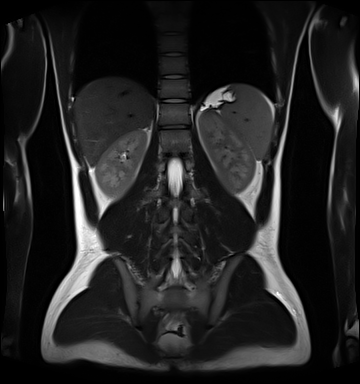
Coronal T2-weighted single-shot (HASTE) MR enterography.
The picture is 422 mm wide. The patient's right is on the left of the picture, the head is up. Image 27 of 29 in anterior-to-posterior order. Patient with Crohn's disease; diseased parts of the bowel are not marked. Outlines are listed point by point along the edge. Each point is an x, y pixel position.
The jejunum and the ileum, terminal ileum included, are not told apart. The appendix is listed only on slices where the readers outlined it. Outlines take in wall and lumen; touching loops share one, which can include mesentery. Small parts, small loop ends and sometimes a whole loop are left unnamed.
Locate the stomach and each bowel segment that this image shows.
The slice passes through the stomach on the patient's left, the sigmoid colon and the rectum.
The stomach is seen at outline 225,85 229,86 234,91 236,100 232,103 225,103 218,108 200,111 199,107 206,95 212,90.
The sigmoid colon is seen at outline 166,313 169,313 171,317 175,317 178,320 182,321 186,327 186,332 183,333 180,327 176,330 167,330 163,325 163,318.
The rectum occupies outline 180,328 181,332 189,339 191,343 189,347 173,354 167,353 158,347 156,342 162,333 166,331 176,331.